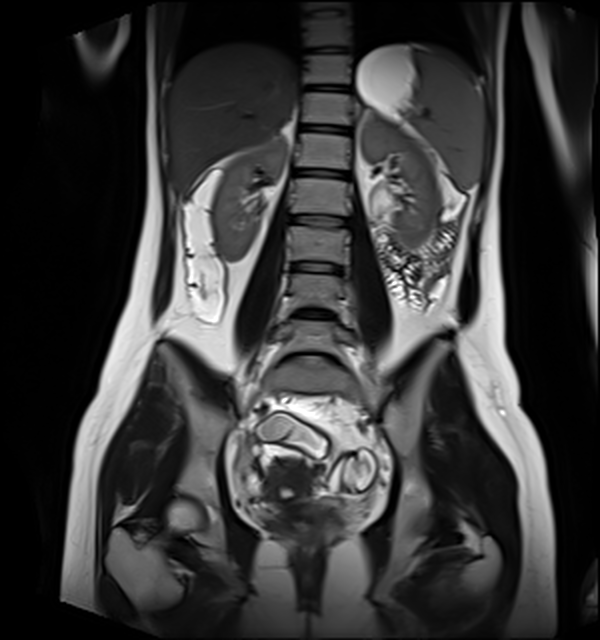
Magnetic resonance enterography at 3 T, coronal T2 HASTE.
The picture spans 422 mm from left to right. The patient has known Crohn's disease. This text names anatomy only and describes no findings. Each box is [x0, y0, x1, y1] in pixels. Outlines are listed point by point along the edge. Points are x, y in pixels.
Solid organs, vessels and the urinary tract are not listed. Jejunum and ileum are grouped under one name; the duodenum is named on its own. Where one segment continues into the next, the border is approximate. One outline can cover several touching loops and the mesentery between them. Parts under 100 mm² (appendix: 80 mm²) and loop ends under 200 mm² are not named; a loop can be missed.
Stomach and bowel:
- Stomach: box [354, 44, 417, 121]
- Small intestine (jejunum and ileum): box [254, 444, 289, 467]; box [282, 398, 321, 417]; outline 374,224 385,224 393,232 395,239 408,250 415,250 427,242 436,233 438,226 451,228 451,249 454,246 455,249 453,253 451,249 445,252 439,273 427,282 423,290 423,311 414,311 407,305 400,305 388,293 376,253 372,233
- Ascending colon: box [180, 168, 227, 327]
- Descending colon: outline 442,172 443,172 444,174 447,174 447,175 449,176 452,180 453,180 453,183 455,184 455,185 457,186 460,190 463,190 464,192 467,192 467,193 469,194 469,203 467,204 467,207 465,208 465,213 463,214 463,219 461,220 461,225 459,226 459,233 457,234 457,239 455,240 455,245 453,246 453,249 451,250 451,275 449,276 449,285 447,286 447,291 445,292 445,295 443,296 443,299 442,299 441,301 438,301 437,303 435,304 435,307 434,307 433,309 429,312 429,313 424,313 424,306 426,305 426,286 428,285 428,282 429,282 430,280 431,280 432,278 436,275 436,274 439,274 440,273 440,270 442,269 442,266 444,265 444,258 446,257 446,252 447,252 448,250 451,250 452,249 452,244 454,243 454,232 452,231 452,228 451,227 448,227 447,225 438,225 438,220 436,219 436,218 438,217 438,212 440,211 440,206 442,205 442,192 440,191 440,184 438,183 438,176 439,176
- Sigmoid colon: outline 276,410 289,412 327,432 333,442 333,451 325,459 312,459 295,447 260,441 254,433 254,426; box [326, 446, 379, 495]